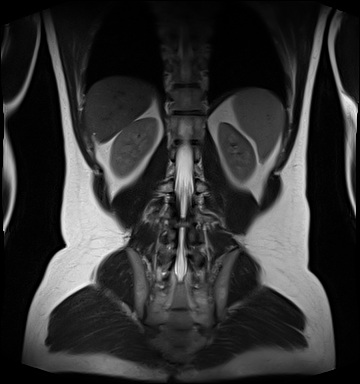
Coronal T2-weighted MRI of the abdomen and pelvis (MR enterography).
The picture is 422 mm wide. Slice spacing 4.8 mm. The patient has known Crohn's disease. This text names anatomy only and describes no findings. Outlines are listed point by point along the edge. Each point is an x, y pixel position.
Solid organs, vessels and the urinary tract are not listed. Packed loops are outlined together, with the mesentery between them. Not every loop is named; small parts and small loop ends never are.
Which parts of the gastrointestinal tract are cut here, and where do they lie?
None of the segments from stomach to rectum is seen here.